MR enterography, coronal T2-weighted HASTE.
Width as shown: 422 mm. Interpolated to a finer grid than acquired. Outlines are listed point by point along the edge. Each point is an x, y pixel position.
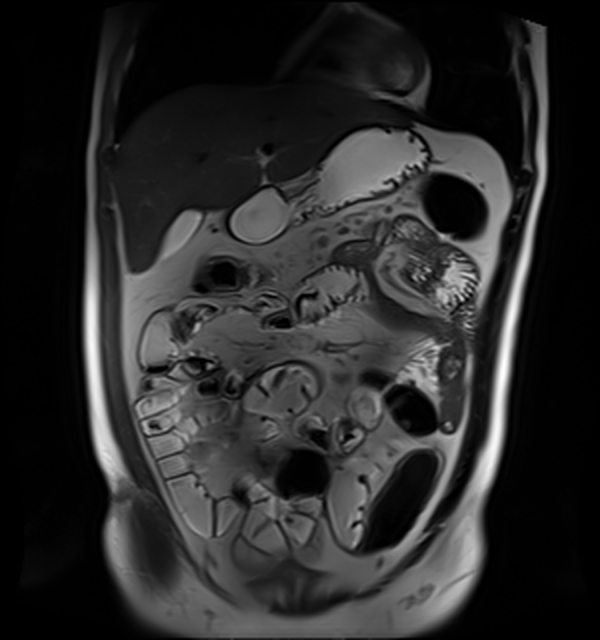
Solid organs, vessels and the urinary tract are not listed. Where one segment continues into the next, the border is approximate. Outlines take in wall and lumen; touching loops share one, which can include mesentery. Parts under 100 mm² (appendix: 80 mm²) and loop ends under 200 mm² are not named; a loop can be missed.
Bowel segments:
- Stomach: outline 368,124 407,126 421,134 431,150 427,171 406,181 391,195 344,207 327,217 312,215 269,243 248,245 230,237 224,218 238,202 268,184 277,186 288,196 297,194 310,183 318,160 340,136
- Small intestine (jejunum and ileum): outline 398,214 417,216 442,240 471,256 479,268 475,300 477,327 465,360 463,411 453,433 442,433 442,406 437,393 422,393 413,383 404,385 394,377 396,364 414,351 418,338 411,331 386,327 355,303 342,305 333,315 315,325 302,325 279,333 262,331 258,318 249,311 228,309 206,321 185,344 186,348 215,356 226,370 237,370 249,376 239,392 241,413 233,421 224,415 219,423 202,425 195,436 201,444 197,473 209,493 216,498 227,496 236,480 253,476 284,500 298,496 321,496 323,500 323,517 311,545 296,549 283,559 272,559 259,569 242,567 232,555 238,526 234,525 221,537 204,539 192,533 174,509 156,462 146,447 132,409 142,377 136,361 142,326 154,310 173,306 184,298 233,306 247,304 264,292 277,292 293,300 300,293 302,280 325,266 338,244 363,238 374,222 391,220, not counting the area inside outline 398,242 405,242 409,248 409,257 399,275 412,290 431,304 433,313 418,313 404,307 382,291 374,275 372,266 380,252 386,246 and outline 190,388 203,398 203,407 186,413 182,407 182,398; outline 356,384 381,388 385,415 353,453 342,455 335,443 324,449 302,437 300,428 312,414 319,414 328,424 341,418 348,407 348,392
- Transverse colon: outline 220,252 233,254 250,264 273,268 277,277 269,285 244,287 231,293 196,293 190,287 196,262 213,258; outline 432,170 457,172 479,188 479,193 471,198 453,220 449,233 434,227 422,205 420,190
- Descending colon: outline 480,192 487,204 487,219 483,231 475,239 454,239 450,235 454,220
- Sigmoid colon: outline 288,360 301,360 317,366 323,376 323,391 313,405 280,419 273,439 260,443 246,429 248,414 240,392 256,372 270,364; outline 286,448 309,448 323,454 332,472 343,468 363,474 369,486 370,502 390,477 396,462 410,450 437,448 445,456 445,465 435,491 415,525 395,547 371,555 350,555 342,551 332,537 324,517 321,495 284,499 276,493 274,478 264,471 262,460 266,456 281,454; outline 364,366 387,372 388,386 411,386 427,396 437,418 435,431 412,435 400,429 394,414 388,411 384,403 388,386 368,387 360,381 358,372